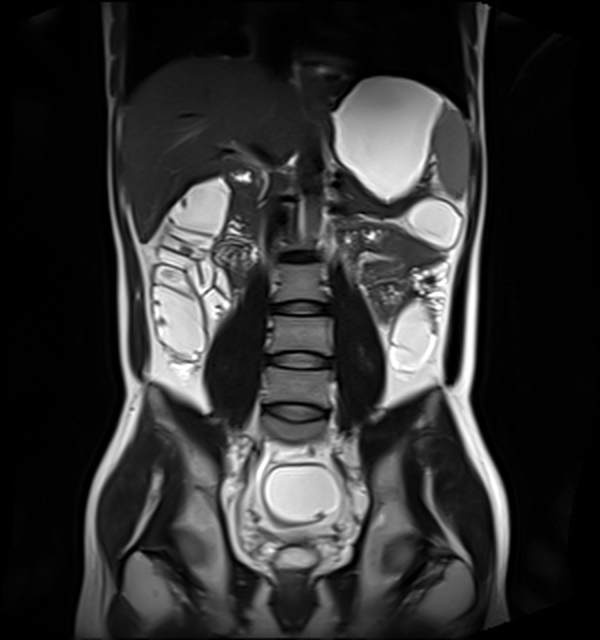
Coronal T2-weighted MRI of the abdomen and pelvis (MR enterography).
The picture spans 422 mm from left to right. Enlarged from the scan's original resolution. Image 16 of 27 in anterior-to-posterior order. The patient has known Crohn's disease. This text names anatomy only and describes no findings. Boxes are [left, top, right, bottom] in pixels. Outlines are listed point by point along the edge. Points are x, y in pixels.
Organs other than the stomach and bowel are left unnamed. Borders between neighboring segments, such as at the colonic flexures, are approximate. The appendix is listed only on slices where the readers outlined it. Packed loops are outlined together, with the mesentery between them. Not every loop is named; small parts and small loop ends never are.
The slice passes through the stomach to the left of the midline, the duodenum to the right of the midline, the small intestine (jejunum and ileum) on both sides of the midline, the ascending colon to the right of the midline, the descending colon to the left of the midline, the sigmoid colon and the rectum.
Bowel segments:
- Stomach: box [328, 74, 445, 205]
- Duodenum: outline 232,214 239,214 247,222 261,248 261,259 249,270 247,277 225,265 218,265 212,259 214,248 222,241 224,222; box [226, 166, 259, 185]
- Small intestine (jejunum and ileum): outline 210,254 211,259 234,282 241,284 231,307 215,323 208,323 202,300 194,291 188,275 202,258; outline 356,214 365,214 376,222 397,224 447,258 449,273 445,303 439,315 421,295 408,295 389,323 378,321 366,290 358,283 356,272 336,239 336,224
- Ascending colon: outline 214,174 223,174 231,184 227,217 211,251 187,268 187,281 205,312 207,345 197,361 170,359 154,333 148,276 156,263 156,244 168,208 194,182
- Descending colon: box [388, 296, 437, 379]; outline 432,166 439,168 439,177 453,194 443,199 451,202 461,214 461,231 451,249 440,249 422,241 406,223 406,212 416,200 426,196 444,197 430,183
- Sigmoid colon: box [260, 444, 343, 525]
- Rectum: box [270, 540, 319, 579]